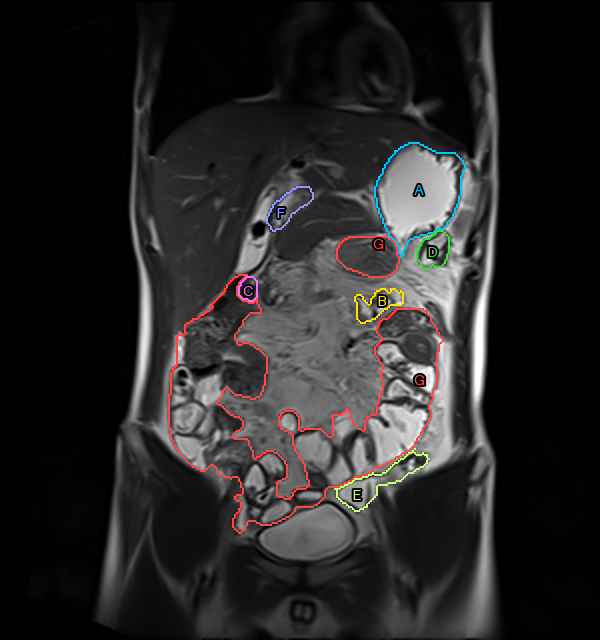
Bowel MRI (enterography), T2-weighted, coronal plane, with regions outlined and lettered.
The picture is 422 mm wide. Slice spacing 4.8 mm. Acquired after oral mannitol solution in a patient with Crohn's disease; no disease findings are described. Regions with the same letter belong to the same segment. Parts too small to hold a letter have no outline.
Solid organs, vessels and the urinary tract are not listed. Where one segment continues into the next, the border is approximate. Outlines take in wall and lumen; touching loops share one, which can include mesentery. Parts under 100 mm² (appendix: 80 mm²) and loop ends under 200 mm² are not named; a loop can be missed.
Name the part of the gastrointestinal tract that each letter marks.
A: stomach
B: transverse colon
C: ascending colon
D: descending colon
E: sigmoid colon
F: duodenum
G: small intestine